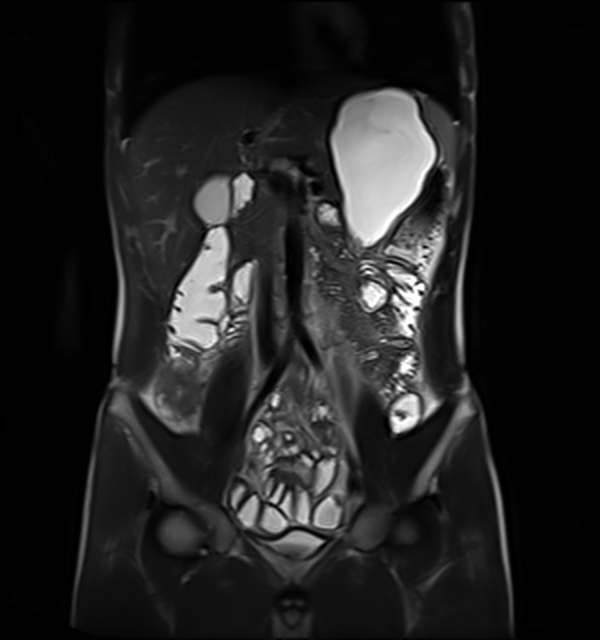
Magnetic resonance enterography at 3 T, coronal T2 HASTE.
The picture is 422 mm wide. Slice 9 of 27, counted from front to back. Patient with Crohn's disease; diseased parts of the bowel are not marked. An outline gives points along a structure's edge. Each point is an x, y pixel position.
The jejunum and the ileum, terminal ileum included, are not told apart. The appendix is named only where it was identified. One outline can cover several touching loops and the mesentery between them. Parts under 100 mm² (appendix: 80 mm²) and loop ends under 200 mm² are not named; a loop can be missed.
The slice passes through the stomach on the left side, the duodenum on both sides, the small intestine on both sides, the appendix on the right side, the cecum on the right side, the ascending colon on the right side, the transverse colon on the left side, the descending colon on the left side and the sigmoid colon.
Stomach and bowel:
- Stomach: outline 380,86 401,86 417,96 423,119 437,140 439,157 419,201 393,224 375,247 356,253 344,241 344,230 336,211 340,205 340,192 326,147 326,132 340,98 356,90
- Duodenum: outline 242,170 255,178 255,197 237,219 230,219 228,182 234,174; outline 248,258 257,258 259,263 253,272 253,297 247,305 240,305 228,293 228,274 238,262; outline 318,200 327,200 333,204 341,237 320,231 314,223 312,214
- Small intestine: outline 232,304 247,308 249,329 233,345 226,345 220,337 220,324 230,313; outline 274,390 281,392 283,401 275,412 273,429 276,432 291,430 300,438 309,436 314,444 318,443 318,438 308,421 308,408 318,398 323,398 331,406 339,436 339,471 333,485 311,506 309,521 305,525 290,525 281,533 266,533 257,527 240,525 228,507 228,490 238,476 243,476 258,494 262,493 260,476 255,471 242,473 242,468 252,451 250,432; outline 320,232 343,238 343,245 349,246 356,254 373,252 378,258 385,258 385,273 395,284 391,303 397,310 399,333 409,338 419,352 417,379 407,391 389,403 356,363 354,352 348,345 348,330 344,327 340,302 337,299 328,301 324,297 315,275 311,279 306,277 310,263 306,244 310,240 317,242, excluding the area inside outline 334,256 338,262 353,270 353,299 357,307 377,324 381,345 376,345 367,337 360,337 356,333 352,302 344,293 342,280 338,277 340,270 335,267 322,269 324,262
- Appendix: outline 160,390 165,392 163,394 165,397 161,403 166,406 171,406 172,408 177,408 181,412 177,421 172,421 171,419 164,417 154,405 154,400
- Cecum: outline 162,370 180,380 195,382 197,403 183,419 180,419 182,412 177,407 162,403 166,397 163,389 157,392 154,399 154,388 158,385
- Ascending colon: outline 212,226 225,226 231,242 225,280 231,307 217,324 219,341 199,356 195,369 191,370 195,381 188,381 162,369 166,363 164,320 174,284 198,253 206,232
- Transverse colon: outline 438,170 447,172 449,189 439,214 439,233 431,242 427,263 415,272 425,289 415,331 411,337 406,337 400,333 398,310 392,303 396,284 386,273 388,264 382,248 396,224 420,201 428,180
- Descending colon: outline 412,388 421,394 423,405 394,405 390,403 394,398 405,394
- Sigmoid colon: outline 328,492 343,498 345,519 343,525 335,531 320,531 310,525 310,510; outline 390,404 423,406 423,415 411,429 394,435 386,423 386,412